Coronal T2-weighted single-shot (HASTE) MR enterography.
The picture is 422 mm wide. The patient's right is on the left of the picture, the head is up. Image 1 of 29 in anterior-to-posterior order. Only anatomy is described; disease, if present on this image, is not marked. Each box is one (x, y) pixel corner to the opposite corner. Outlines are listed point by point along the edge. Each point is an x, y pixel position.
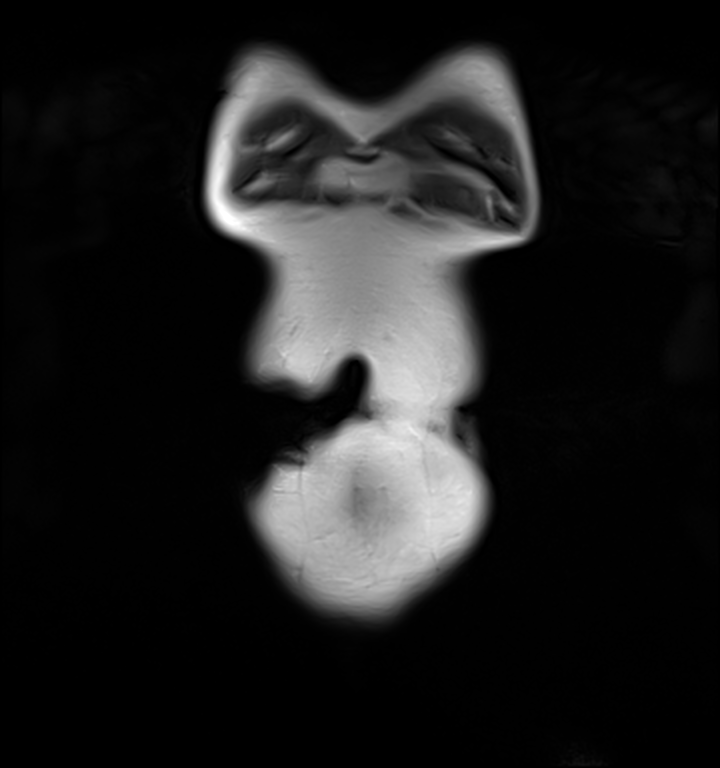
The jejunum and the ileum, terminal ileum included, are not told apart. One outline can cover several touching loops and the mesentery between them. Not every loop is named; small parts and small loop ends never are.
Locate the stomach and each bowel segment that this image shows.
No stomach, small bowel, colon or rectum is identified on this slice.